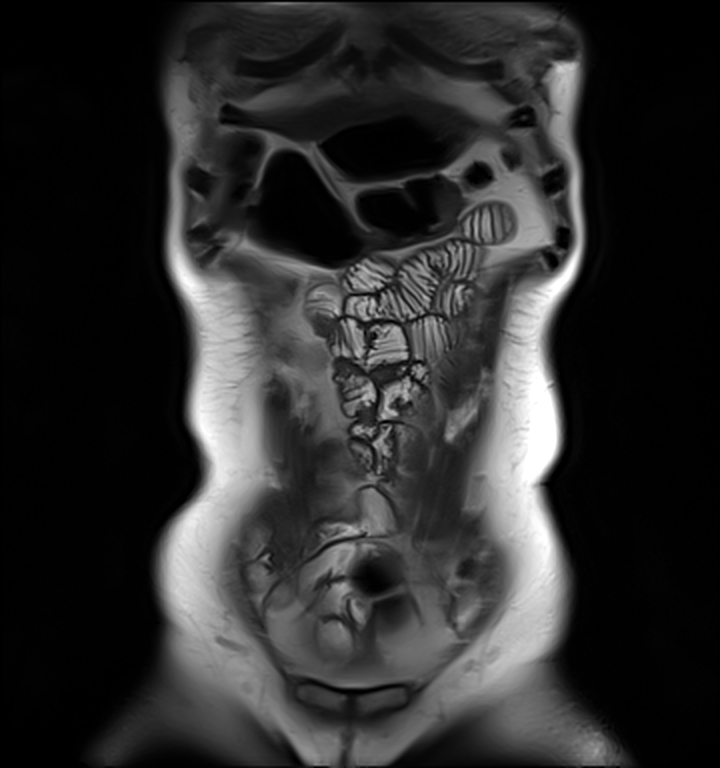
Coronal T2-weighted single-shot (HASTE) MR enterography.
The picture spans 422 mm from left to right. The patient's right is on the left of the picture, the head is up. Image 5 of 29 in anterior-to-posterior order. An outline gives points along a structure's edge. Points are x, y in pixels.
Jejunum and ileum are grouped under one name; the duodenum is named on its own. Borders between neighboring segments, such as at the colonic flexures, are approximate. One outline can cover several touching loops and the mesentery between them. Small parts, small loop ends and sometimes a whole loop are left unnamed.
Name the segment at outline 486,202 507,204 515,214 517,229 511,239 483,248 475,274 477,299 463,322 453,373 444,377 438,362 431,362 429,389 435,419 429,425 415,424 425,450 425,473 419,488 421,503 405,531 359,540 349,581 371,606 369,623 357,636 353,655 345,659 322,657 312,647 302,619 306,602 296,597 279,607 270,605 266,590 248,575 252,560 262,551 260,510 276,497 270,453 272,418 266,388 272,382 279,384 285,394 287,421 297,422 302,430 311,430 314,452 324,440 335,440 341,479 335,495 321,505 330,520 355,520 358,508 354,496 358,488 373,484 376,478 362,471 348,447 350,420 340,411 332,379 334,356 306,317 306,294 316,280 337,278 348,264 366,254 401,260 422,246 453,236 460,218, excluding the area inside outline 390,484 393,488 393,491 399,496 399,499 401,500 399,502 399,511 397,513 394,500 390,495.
Small intestine (jejunum and ileum).
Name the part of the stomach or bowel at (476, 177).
Transverse colon.
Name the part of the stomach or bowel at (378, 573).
Sigmoid colon.
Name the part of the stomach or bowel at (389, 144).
Stomach.
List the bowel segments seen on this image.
Seen on this image: the stomach, the small intestine (jejunum and ileum) on both sides, the transverse colon on both sides and the sigmoid colon.